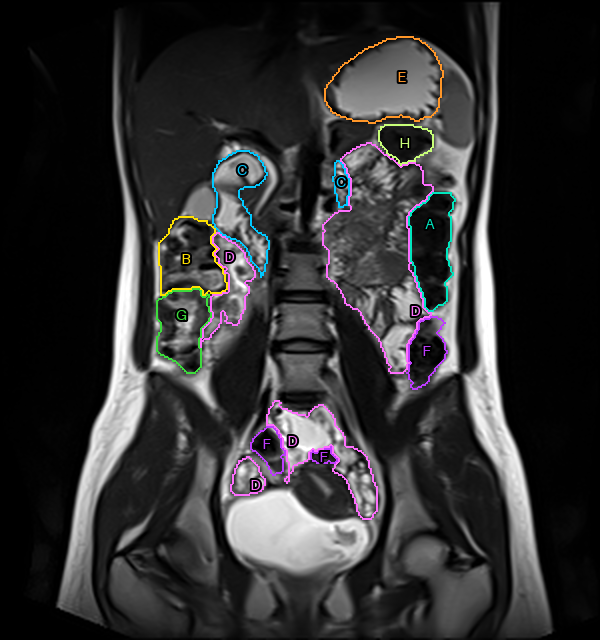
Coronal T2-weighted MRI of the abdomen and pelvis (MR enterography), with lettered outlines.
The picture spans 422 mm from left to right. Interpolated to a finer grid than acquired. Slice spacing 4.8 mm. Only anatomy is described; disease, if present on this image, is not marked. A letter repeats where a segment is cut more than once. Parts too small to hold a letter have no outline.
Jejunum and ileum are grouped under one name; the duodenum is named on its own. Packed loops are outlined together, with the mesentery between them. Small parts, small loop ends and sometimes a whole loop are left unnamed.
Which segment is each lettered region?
A: transverse colon
B: ascending colon
C: duodenum
D: small bowel
E: stomach
F: sigmoid colon
G: cecum
H: descending colon